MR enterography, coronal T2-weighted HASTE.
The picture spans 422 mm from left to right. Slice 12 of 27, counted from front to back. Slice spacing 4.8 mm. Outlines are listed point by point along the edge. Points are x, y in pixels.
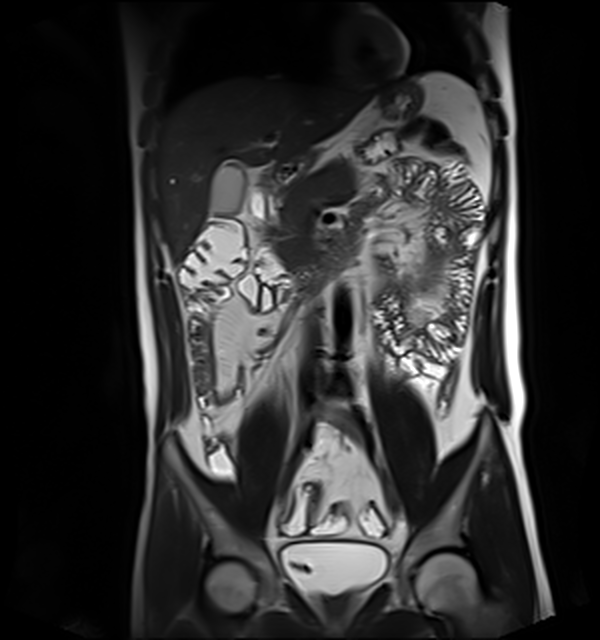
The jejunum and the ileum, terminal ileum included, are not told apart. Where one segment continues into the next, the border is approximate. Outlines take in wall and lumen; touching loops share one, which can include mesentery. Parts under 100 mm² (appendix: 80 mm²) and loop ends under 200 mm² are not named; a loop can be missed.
The stomach occupies outline (402, 78) (417, 80) (425, 90) (425, 101) (419, 113) (390, 121) (380, 111) (378, 102) (382, 92).
The duodenum lies in 2 separate regions: outline (306, 146) (321, 146) (325, 149) (321, 157) (299, 179) (281, 193) (266, 193) (258, 187) (256, 178) (262, 170); outline (376, 172) (385, 174) (391, 195) (369, 217) (363, 218) (367, 233) (361, 247) (329, 277) (313, 285) (300, 285) (292, 281) (288, 275) (292, 270) (309, 266) (319, 260) (342, 237) (350, 204) (372, 189) (370, 178).
Small intestine (jejunum and ileum), 5 separate parts: outline (218, 284) (231, 286) (233, 295) (227, 303) (217, 308) (213, 320) (217, 360) (215, 391) (217, 397) (221, 398) (236, 387) (238, 362) (245, 368) (245, 389) (235, 401) (227, 405) (218, 403) (213, 409) (202, 409) (196, 403) (196, 380) (186, 335) (186, 320) (192, 314) (186, 311) (184, 300) (190, 294) (205, 292); outline (202, 412) (205, 412) (213, 422) (213, 433) (209, 435) (204, 433) (204, 426) (200, 419); outline (222, 444) (227, 446) (225, 451) (235, 464) (233, 477) (216, 475) (204, 463) (204, 460) (217, 452); outline (262, 246) (283, 258) (283, 267) (289, 279) (299, 284) (301, 289) (291, 298) (287, 309) (274, 309) (265, 315) (252, 315) (246, 309) (244, 298) (236, 291) (236, 282) (238, 278) (252, 273) (252, 268) (258, 261) (256, 252); outline (406, 156) (431, 160) (440, 166) (446, 160) (465, 164) (467, 177) (473, 180) (483, 196) (481, 205) (487, 216) (483, 220) (485, 229) (475, 264) (465, 343) (455, 359) (447, 364) (447, 373) (433, 393) (408, 385) (408, 374) (403, 369) (395, 375) (386, 371) (384, 354) (378, 349) (378, 326) (372, 321) (372, 300) (378, 289) (378, 274) (370, 263) (372, 256) (391, 256) (398, 278) (409, 272) (417, 280) (426, 267) (428, 246) (422, 239) (422, 232) (434, 217) (434, 208) (408, 207) (404, 194) (394, 193) (386, 177) (392, 160), minus the area inside outline (444, 280) (449, 295) (441, 304) (443, 313) (439, 319) (426, 321) (412, 335) (404, 306) (411, 304) (414, 298) (423, 300) (435, 294).
The appendix occupies outline (202, 434) (213, 436) (219, 442) (219, 449) (209, 457) (204, 455) (202, 449).
Ascending colon: outline (216, 216) (237, 216) (245, 224) (249, 238) (249, 265) (239, 277) (232, 277) (205, 291) (186, 293) (176, 283) (176, 270) (188, 257) (188, 250) (194, 245) (206, 220).
The transverse colon lies in 2 separate regions: outline (256, 192) (281, 202) (277, 215) (271, 221) (258, 219) (248, 211) (248, 204); outline (416, 114) (425, 114) (447, 126) (451, 143) (441, 153) (430, 153) (424, 149) (420, 142) (426, 136) (420, 133) (411, 141) (402, 141) (403, 149) (392, 153) (383, 163) (362, 163) (354, 151) (356, 146) (363, 144) (378, 130) (403, 126).
The sigmoid colon appears in 3 parts: outline (318, 480) (323, 482) (325, 495) (317, 521) (328, 513) (334, 502) (349, 500) (351, 527) (331, 537) (278, 537) (274, 524) (292, 503) (294, 488) (302, 482); outline (368, 500) (375, 500) (377, 509) (387, 520) (389, 533) (385, 537) (370, 539) (367, 535) (362, 535) (356, 527) (358, 512); outline (456, 358) (459, 360) (459, 381) (455, 386) (449, 413) (442, 417) (436, 409) (436, 396) (440, 380) (448, 373) (448, 364).